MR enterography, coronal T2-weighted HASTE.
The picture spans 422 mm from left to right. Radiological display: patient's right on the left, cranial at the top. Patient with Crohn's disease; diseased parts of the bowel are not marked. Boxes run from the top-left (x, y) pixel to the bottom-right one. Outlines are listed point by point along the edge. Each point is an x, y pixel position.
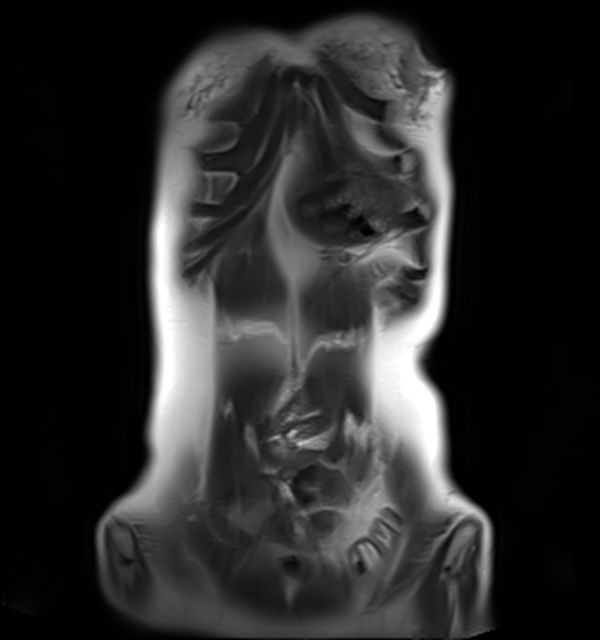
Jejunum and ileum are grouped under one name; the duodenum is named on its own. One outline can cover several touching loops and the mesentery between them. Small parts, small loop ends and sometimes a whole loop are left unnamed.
The stomach is seen at box (288, 168) to (401, 247).
The jejunum/ileum lies in 4 separate regions: outline 314,464 333,468 343,476 347,482 349,501 328,501 319,489 306,487 315,496 315,503 309,507 300,507 294,503 289,517 294,522 301,522 322,512 331,512 335,514 335,519 331,522 331,533 317,545 306,545 303,541 297,545 282,543 270,535 270,520 278,509 274,499 276,488 280,482 289,482 291,488 294,478; outline 296,398 303,398 307,402 308,416 323,416 327,422 323,431 309,441 300,443 299,447 286,443 272,433 272,424 278,412; box (280, 556) to (307, 575); outline 390,260 393,263 377,283 372,283 362,275 362,270 374,262.
The sigmoid colon lies at box (348, 510) to (399, 583).